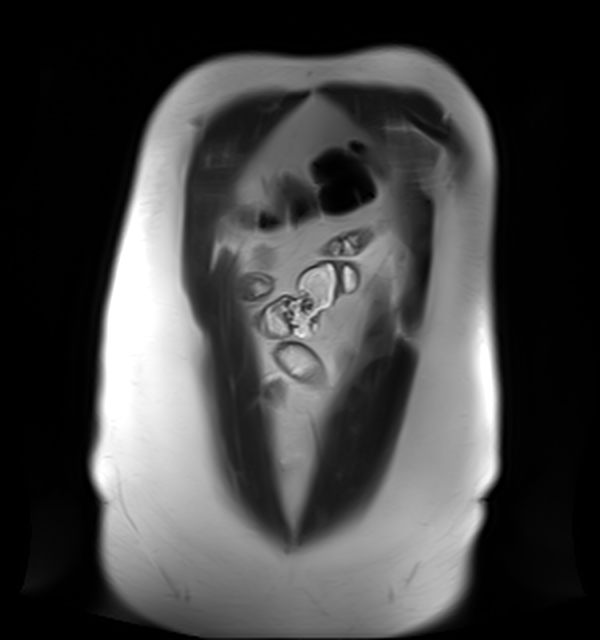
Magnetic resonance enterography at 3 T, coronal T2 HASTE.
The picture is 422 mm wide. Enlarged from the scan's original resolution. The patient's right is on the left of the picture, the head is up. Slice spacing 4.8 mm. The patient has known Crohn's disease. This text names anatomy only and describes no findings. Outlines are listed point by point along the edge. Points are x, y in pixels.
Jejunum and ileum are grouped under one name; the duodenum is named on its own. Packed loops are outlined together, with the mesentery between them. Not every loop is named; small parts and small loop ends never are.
Seen on this image: the small intestine (jejunum and ileum) on both sides of the midline and the transverse colon.
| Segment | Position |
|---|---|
| small intestine (jejunum and ileum) | outline 252,272 265,272 273,278 273,291 261,301 244,299 244,278; outline 360,228 371,230 371,241 357,255 341,258 357,266 357,289 353,293 342,293 331,307 324,309 319,314 317,331 301,340 319,356 325,377 319,383 298,381 282,371 274,361 274,350 282,340 268,337 260,329 260,310 282,294 297,296 296,278 302,270 320,260 336,259 324,255 322,248 326,242 |
| transverse colon | outline 352,140 365,146 361,161 377,186 377,195 371,203 335,217 320,211 313,219 299,225 290,223 286,207 285,223 279,229 258,229 258,214 278,205 280,188 286,176 297,180 315,198 318,184 310,175 310,160 332,146 347,150 348,142 |